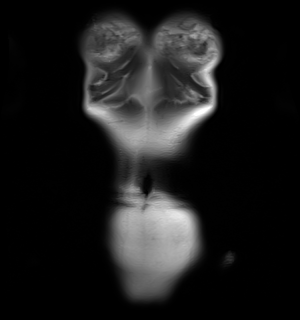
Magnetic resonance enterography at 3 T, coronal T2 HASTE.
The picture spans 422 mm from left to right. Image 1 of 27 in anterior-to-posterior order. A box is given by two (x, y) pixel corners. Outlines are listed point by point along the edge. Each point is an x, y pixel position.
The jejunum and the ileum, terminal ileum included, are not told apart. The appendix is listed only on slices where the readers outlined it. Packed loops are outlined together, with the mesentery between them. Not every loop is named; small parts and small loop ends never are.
This image shows no part of the stomach, small intestine, colon or rectum.